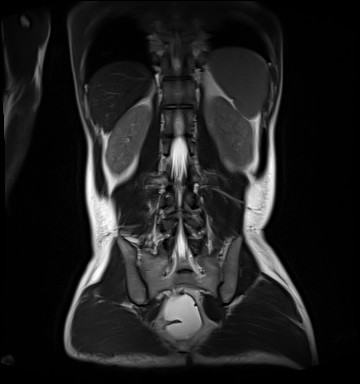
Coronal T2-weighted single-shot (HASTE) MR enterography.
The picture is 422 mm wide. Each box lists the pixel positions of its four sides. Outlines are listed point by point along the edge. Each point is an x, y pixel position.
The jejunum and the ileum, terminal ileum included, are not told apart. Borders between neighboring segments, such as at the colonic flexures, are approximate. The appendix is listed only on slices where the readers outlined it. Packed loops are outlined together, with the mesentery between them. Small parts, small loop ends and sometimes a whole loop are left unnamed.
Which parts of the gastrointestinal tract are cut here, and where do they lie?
The slice passes through the rectum.
The rectum is seen at box left=161, top=292, right=203, bottom=341.